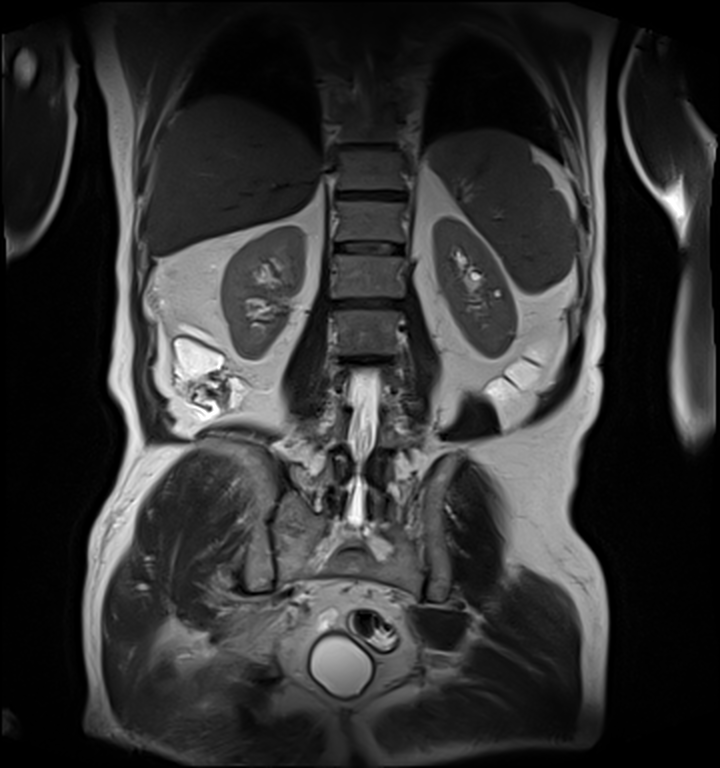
Coronal T2-weighted MRI of the abdomen and pelvis (MR enterography).
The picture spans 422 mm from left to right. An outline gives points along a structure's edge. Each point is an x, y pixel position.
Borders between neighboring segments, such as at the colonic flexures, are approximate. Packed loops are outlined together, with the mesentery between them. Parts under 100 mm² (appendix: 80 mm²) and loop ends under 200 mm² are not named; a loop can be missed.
Seen on this image: the small intestine to the right of the midline, the cecum to the right of the midline, the ascending colon to the right of the midline, the descending colon to the left of the midline, the sigmoid colon and the rectum.
The small intestine is seen at outline 198,384 203,384 217,396 219,415 208,415 201,405 190,403 187,397 178,393 180,386 195,388.
The cecum is seen at outline 174,348 206,364 213,364 222,372 227,370 245,378 251,384 249,395 235,411 228,413 222,405 220,392 212,389 209,383 202,381 193,387 187,383 174,383.
Ascending colon: outline 178,322 193,322 211,330 225,350 225,363 216,367 174,347 172,336.
The descending colon lies at outline 540,340 549,342 549,367 539,379 511,401 498,401 480,393 490,378 502,377 502,368 510,360 522,357 528,344.
The sigmoid colon is seen at outline 352,608 373,608 383,614 397,628 395,633 401,638 399,647 382,655 370,649 357,635 352,635 346,629 346,616.
The rectum is seen at outline 330,628 349,634 375,658 373,685 349,701 334,699 308,675 308,648.